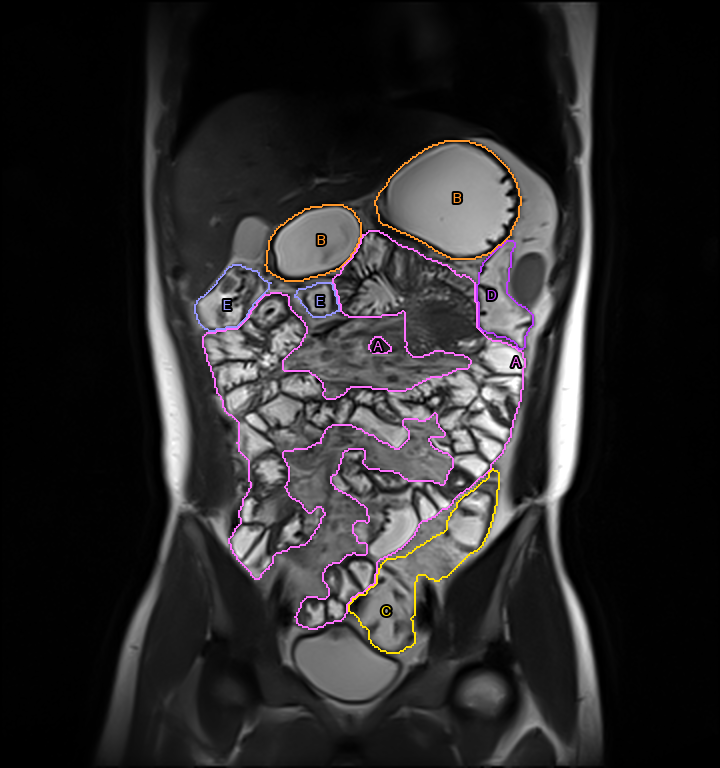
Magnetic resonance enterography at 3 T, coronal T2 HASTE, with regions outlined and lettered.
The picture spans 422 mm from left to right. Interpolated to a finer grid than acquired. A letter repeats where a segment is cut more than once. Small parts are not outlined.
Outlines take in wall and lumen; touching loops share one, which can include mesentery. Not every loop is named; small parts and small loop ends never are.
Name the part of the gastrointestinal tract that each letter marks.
A: small bowel
B: stomach
C: sigmoid colon
D: descending colon
E: transverse colon